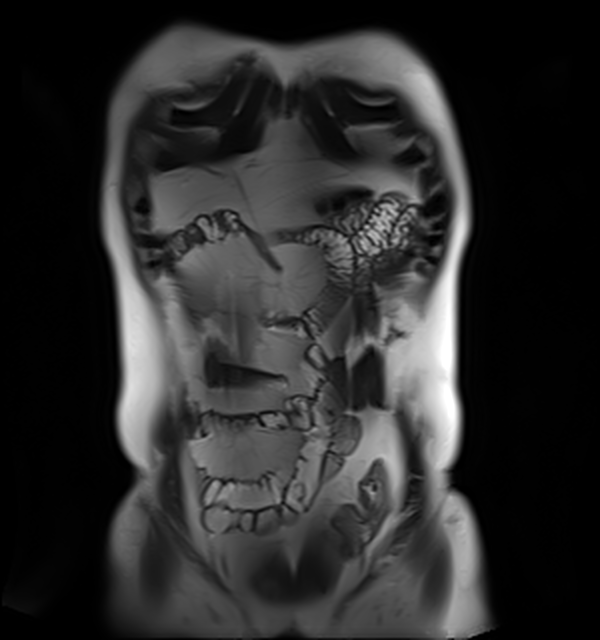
MR enterography, coronal T2-weighted HASTE.
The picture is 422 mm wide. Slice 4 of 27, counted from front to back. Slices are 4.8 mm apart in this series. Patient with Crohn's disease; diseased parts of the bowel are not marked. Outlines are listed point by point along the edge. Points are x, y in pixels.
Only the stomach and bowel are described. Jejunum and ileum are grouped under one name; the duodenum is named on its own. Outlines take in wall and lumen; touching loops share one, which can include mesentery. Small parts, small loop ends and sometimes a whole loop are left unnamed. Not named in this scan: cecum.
Gastrointestinal tract on this slice:
- Jejunum/ileum: outline 224,208 231,208 241,216 241,227 233,235 226,235 221,241 194,245 183,257 168,257 164,253 162,242 166,238 171,238 176,232 183,232 200,214 213,216; outline 386,192 401,192 419,210 413,257 399,276 397,287 373,284 373,299 379,316 375,333 358,331 350,293 325,331 315,340 326,354 343,354 348,370 366,348 375,348 381,354 381,405 376,407 368,403 349,412 361,424 357,447 333,477 322,479 317,484 309,509 300,513 293,523 280,525 263,535 246,533 235,527 225,533 208,533 200,523 200,468 212,478 226,480 257,480 266,472 289,478 304,441 301,431 289,427 246,427 239,431 218,429 209,437 190,437 188,414 192,408 200,412 213,410 226,416 281,410 284,400 304,387 302,358 312,340 300,339 291,333 276,333 262,327 256,316 262,310 299,316 318,299 328,279 328,268 317,245 297,241 272,245 270,234 276,230 301,230 316,224 331,224 346,212 375,202, minus the area inside outline 322,430 327,432 327,441 325,442 325,445 322,441 322,436 320,435; outline 212,340 219,342 227,350 230,362 270,374 283,374 289,387 278,389 265,381 245,387 208,385 204,375 204,362; outline 240,314 249,316 253,324 253,331 249,338 249,351 245,361 240,359 240,340 238,339 238,324 236,323 236,318
- Transverse colon: outline 338,186 367,186 373,197 369,203 346,211 333,221 320,217 312,207 314,198
- Sigmoid colon: outline 376,458 381,458 387,468 391,509 377,535 361,553 348,559 338,549 336,532 330,520 342,504 360,507 358,482